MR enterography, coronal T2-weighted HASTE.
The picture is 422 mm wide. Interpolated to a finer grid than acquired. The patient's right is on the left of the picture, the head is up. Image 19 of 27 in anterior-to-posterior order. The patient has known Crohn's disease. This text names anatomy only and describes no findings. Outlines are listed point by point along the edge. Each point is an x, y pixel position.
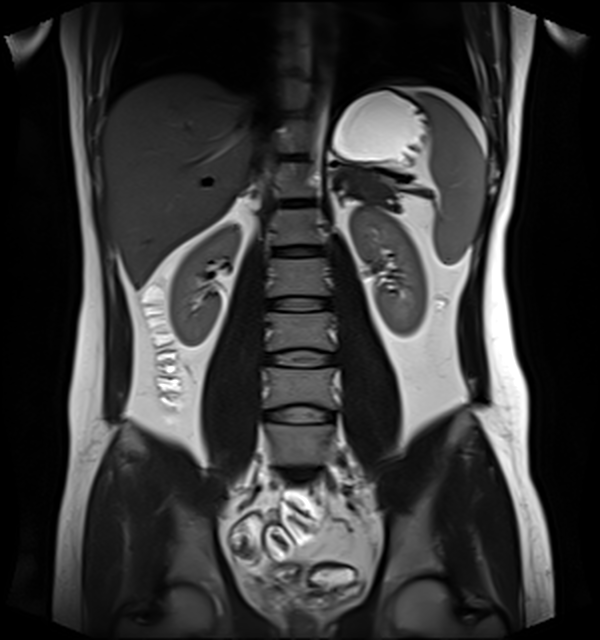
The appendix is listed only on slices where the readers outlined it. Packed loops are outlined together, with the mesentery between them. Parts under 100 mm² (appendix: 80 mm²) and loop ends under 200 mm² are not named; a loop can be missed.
This slice shows the stomach to the left of the midline, the small intestine, the ascending colon to the right of the midline, the sigmoid colon and the rectum.
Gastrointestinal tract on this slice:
- Stomach: outline 376,88 393,88 413,98 429,116 425,147 411,165 350,163 336,157 328,147 328,134 340,110 356,96
- Small intestine: outline 286,488 309,490 323,506 323,517 315,526 313,539 296,547 289,559 281,563 274,563 265,555 260,555 253,563 238,561 228,545 232,524 252,510 267,512 275,508
- Ascending colon: outline 148,284 157,284 161,288 161,327 173,336 171,345 177,350 177,377 181,380 181,393 179,411 175,415 168,415 158,399 160,392 156,387 156,348 152,341 152,330 148,327 140,307 140,294
- Sigmoid colon: outline 284,564 297,564 301,568 301,575 291,583 274,581 270,572 276,566; outline 322,560 353,566 357,570 355,583 335,591 308,587 304,566 307,570 312,564
- Rectum: outline 292,608 309,614 315,620 315,631 307,639 296,639 288,631 286,614